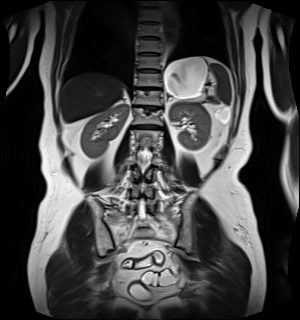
MR enterography, coronal T2-weighted HASTE.
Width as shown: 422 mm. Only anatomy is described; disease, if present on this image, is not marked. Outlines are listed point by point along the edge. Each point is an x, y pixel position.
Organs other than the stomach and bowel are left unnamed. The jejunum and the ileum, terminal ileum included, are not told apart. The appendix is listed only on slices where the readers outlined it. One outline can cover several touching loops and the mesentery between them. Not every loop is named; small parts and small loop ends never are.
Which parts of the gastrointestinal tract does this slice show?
Seen on this image: the stomach on the left side, the descending colon on the left side, the sigmoid colon on both sides and the rectum.
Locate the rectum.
Outline 136,280 140,280 144,284 147,285 147,287 150,290 152,295 149,300 139,300 128,293 128,285.
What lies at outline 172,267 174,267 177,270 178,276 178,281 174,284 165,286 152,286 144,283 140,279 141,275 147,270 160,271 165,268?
Sigmoid colon.
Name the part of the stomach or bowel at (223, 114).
Descending colon.
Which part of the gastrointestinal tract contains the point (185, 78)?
Stomach.